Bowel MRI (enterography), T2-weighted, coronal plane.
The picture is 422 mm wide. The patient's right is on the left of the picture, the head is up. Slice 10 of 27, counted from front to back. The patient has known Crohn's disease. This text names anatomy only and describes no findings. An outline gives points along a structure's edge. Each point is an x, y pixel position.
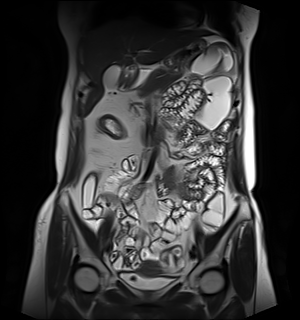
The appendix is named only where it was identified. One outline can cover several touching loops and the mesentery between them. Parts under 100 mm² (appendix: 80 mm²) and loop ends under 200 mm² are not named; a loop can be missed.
The slice passes through the stomach on both sides of the midline, the duodenum, the small intestine (jejunum and ileum) on both sides of the midline, the transverse colon on both sides of the midline and the sigmoid colon.
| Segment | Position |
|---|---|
| stomach | outline (147, 67) (151, 69) (150, 73) (138, 87) (132, 89) (128, 92) (121, 91) (118, 89) (119, 78) (122, 72) (126, 75) (131, 75) (135, 73) (138, 69); outline (199, 39) (205, 40) (205, 47) (192, 59) (190, 65) (182, 72) (175, 72) (173, 70) (170, 70) (164, 64) (164, 59) (173, 52) (180, 51) (186, 46) (196, 42) |
| duodenum | outline (131, 63) (135, 63) (138, 66) (137, 70) (131, 74) (124, 73) (123, 68); outline (158, 125) (160, 125) (163, 127) (163, 131) (165, 134) (165, 137) (163, 137) (160, 140) (157, 139) (157, 126) |
| small intestine (jejunum and ileum) | outline (192, 75) (200, 79) (200, 87) (205, 94) (201, 105) (194, 113) (192, 119) (209, 131) (216, 129) (226, 119) (231, 121) (232, 130) (227, 149) (224, 187) (223, 189) (216, 191) (204, 203) (203, 209) (195, 216) (189, 227) (186, 230) (183, 230) (166, 248) (160, 252) (157, 260) (145, 260) (137, 269) (132, 271) (116, 270) (111, 265) (109, 255) (112, 250) (113, 241) (120, 230) (120, 224) (115, 213) (109, 208) (105, 207) (101, 214) (103, 221) (99, 227) (95, 229) (89, 225) (82, 216) (82, 180) (91, 171) (97, 171) (99, 173) (100, 177) (96, 185) (95, 199) (100, 194) (106, 192) (104, 190) (104, 181) (110, 175) (115, 175) (119, 172) (122, 160) (132, 154) (136, 155) (138, 159) (135, 171) (128, 176) (119, 177) (114, 192) (109, 193) (116, 195) (119, 187) (123, 185) (129, 187) (139, 185) (141, 188) (141, 194) (138, 198) (134, 200) (138, 213) (138, 227) (147, 233) (150, 238) (153, 240) (148, 226) (150, 222) (156, 221) (158, 217) (159, 208) (157, 201) (159, 198) (156, 192) (156, 174) (162, 176) (164, 172) (169, 168) (170, 164) (172, 164) (175, 167) (173, 170) (173, 177) (177, 182) (180, 182) (184, 175) (184, 165) (196, 157) (188, 153) (179, 144) (177, 144) (175, 134) (169, 130) (165, 124) (160, 120) (158, 117) (158, 111) (162, 106) (162, 96) (165, 90) (180, 80) (187, 81), excluding the area inside outline (172, 191) (176, 193) (179, 200) (174, 200) (169, 197) (163, 197) (167, 196), outline (123, 238) (124, 238) (123, 239) (123, 252) (121, 252) (118, 249) (118, 246) and outline (138, 239) (140, 240) (140, 247) (137, 249) (135, 245) |
| transverse colon | outline (106, 114) (112, 115) (121, 123) (126, 131) (125, 137) (114, 139) (99, 128) (98, 120) (100, 117); outline (216, 42) (225, 43) (230, 49) (233, 57) (233, 66) (227, 72) (224, 73) (232, 80) (231, 108) (228, 116) (216, 128) (209, 130) (193, 119) (195, 113) (202, 105) (206, 94) (201, 87) (201, 79) (192, 73) (189, 67) (197, 55) |
| sigmoid colon | outline (177, 244) (182, 247) (182, 257) (185, 265) (180, 271) (172, 273) (161, 265) (159, 258) (163, 250); outline (221, 190) (223, 191) (225, 196) (224, 217) (220, 226) (213, 231) (210, 231) (206, 228) (206, 225) (201, 219) (201, 213) (204, 209) (205, 203) (216, 192) |